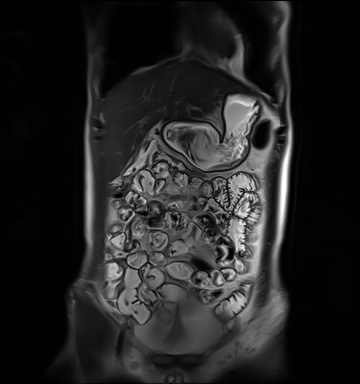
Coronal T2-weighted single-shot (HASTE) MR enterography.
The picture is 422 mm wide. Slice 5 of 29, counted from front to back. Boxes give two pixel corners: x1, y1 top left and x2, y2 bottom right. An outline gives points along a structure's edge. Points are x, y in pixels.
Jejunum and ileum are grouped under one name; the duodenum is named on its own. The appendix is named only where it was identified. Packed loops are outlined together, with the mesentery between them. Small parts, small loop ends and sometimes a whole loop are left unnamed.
This slice shows the stomach, the small intestine on both sides of the midline, the cecum to the right of the midline, the transverse colon on both sides of the midline, the descending colon to the left of the midline and the sigmoid colon to the left of the midline.
Bowel segments:
- Stomach: outline 231,92 253,94 261,106 260,115 254,123 249,135 249,153 239,165 232,169 204,172 195,168 184,157 170,149 163,142 160,135 161,128 167,120 184,118 208,121 221,133 222,103 225,95
- Small intestine: outline 144,169 150,169 155,173 158,173 163,169 171,172 184,172 193,177 206,180 216,176 226,178 239,171 254,174 259,182 256,192 260,200 261,212 258,221 247,237 246,244 251,249 252,255 246,260 248,264 246,272 239,273 233,280 225,282 220,287 222,290 221,294 209,303 202,303 188,293 178,303 176,310 169,320 162,320 154,311 144,324 139,324 131,316 123,314 117,307 118,299 124,289 123,277 125,269 113,256 112,253 117,257 120,252 110,243 107,235 109,228 114,223 123,222 111,204 113,186 121,180 124,171 126,175 130,175, minus the area inside outline 188,186 197,192 197,194 192,199 192,209 202,211 203,213 191,216 187,212 182,210 187,201 181,196 181,193 182,190, outline 144,194 146,194 152,197 165,194 169,197 169,198 165,202 162,202 157,199 148,199 144,195, outline 166,229 181,231 184,235 184,238 180,237 170,241 169,235 165,230, outline 146,232 147,232 149,245 152,249 149,252 142,249 140,243 140,240, outline 198,239 201,239 207,245 213,246 214,261 217,267 196,256 192,256 190,261 180,259 170,260 172,258 188,254 193,247 194,241 and outline 183,284 186,284 190,286 188,290 187,290 187,289 184,286
- Cecum: box x1=101 y1=259 x2=123 y2=299
- Transverse colon: outline 152,138 154,138 158,142 163,151 181,160 190,170 197,170 205,173 207,177 193,176 170,166 163,160 156,161 150,167 146,167 134,173 126,174 125,170 138,148 144,142; box x1=251 y1=119 x2=272 y2=149
- Descending colon: box x1=228 y1=279 x2=254 y2=314
- Sigmoid colon: outline 226,297 227,297 228,304 230,305 228,306 236,315 226,323 222,323 215,317 213,308